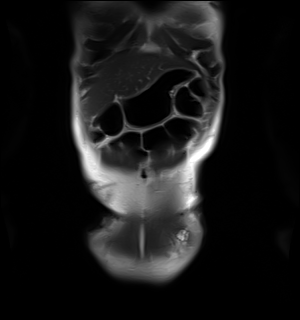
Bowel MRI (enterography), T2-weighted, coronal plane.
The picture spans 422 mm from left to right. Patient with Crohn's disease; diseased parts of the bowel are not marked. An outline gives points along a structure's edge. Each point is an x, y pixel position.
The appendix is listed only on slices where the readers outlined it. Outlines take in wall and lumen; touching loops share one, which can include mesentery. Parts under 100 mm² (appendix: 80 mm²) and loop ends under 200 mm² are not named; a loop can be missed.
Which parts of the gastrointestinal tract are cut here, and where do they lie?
This slice shows the stomach on both sides of the midline, the small intestine to the left of the midline and the transverse colon on both sides of the midline.
Stomach: outline 181,65 193,66 195,68 195,74 188,81 177,86 174,90 171,96 171,113 161,122 151,126 141,128 129,125 124,117 121,103 122,101 146,89 164,71.
The small intestine is seen at outline 182,231 187,232 187,236 184,240 180,240 177,237 177,235.
The transverse colon lies in 2 separate regions: outline 114,103 116,103 120,108 123,123 122,128 115,135 108,135 100,141 95,141 91,137 91,133 102,129 100,126 96,126 93,121; outline 196,77 202,78 206,88 206,95 202,99 198,99 202,107 202,114 201,116 193,119 197,122 195,133 184,145 185,156 179,163 163,166 156,170 151,165 152,155 146,149 143,150 146,157 141,160 135,168 115,166 102,159 101,148 115,140 122,134 127,132 138,132 141,134 149,129 162,125 175,116 180,116 175,108 175,94 180,87 186,86.